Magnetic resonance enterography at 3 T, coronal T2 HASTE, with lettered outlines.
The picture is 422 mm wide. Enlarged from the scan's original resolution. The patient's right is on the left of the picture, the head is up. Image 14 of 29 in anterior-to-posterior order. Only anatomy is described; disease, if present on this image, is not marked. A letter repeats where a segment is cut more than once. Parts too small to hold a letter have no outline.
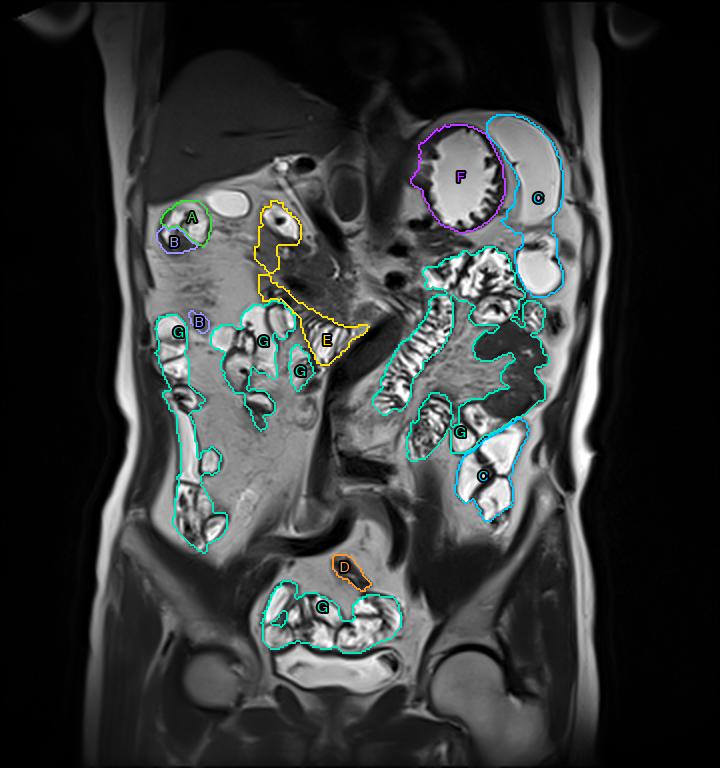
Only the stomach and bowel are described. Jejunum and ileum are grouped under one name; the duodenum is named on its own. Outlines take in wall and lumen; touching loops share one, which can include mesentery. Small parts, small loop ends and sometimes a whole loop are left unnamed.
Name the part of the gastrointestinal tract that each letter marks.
A: transverse colon
B: ascending colon
C: descending colon
D: sigmoid colon
E: duodenum
F: stomach
G: small intestine (jejunum and ileum)